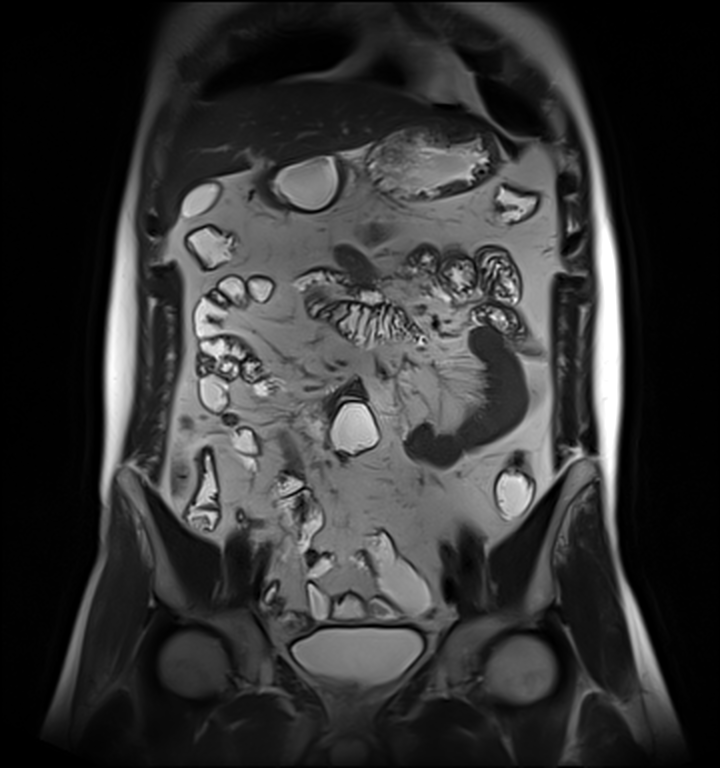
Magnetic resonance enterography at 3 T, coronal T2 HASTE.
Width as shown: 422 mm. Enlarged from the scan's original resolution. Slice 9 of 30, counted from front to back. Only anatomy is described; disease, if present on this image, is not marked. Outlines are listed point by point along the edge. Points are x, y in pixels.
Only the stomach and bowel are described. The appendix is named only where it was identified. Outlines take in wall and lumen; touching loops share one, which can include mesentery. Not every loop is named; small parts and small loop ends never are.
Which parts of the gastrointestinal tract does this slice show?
This slice shows the stomach on both sides of the midline, the small bowel on both sides of the midline, the transverse colon on both sides of the midline, the descending colon on the patient's left and the sigmoid colon.
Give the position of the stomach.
Outline (458, 118) (477, 118) (489, 124) (499, 154) (495, 175) (465, 193) (392, 201) (376, 193) (369, 183) (350, 177) (341, 197) (319, 213) (272, 207) (260, 193) (258, 182) (262, 174) (278, 164) (322, 152) (357, 162) (376, 140) (394, 128).
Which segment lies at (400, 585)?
Sigmoid colon.
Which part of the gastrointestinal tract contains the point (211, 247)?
Transverse colon.
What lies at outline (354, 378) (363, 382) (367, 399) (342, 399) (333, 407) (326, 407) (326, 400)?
Small bowel.
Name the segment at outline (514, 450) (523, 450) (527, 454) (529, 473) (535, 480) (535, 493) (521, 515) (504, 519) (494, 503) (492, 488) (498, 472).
Descending colon.